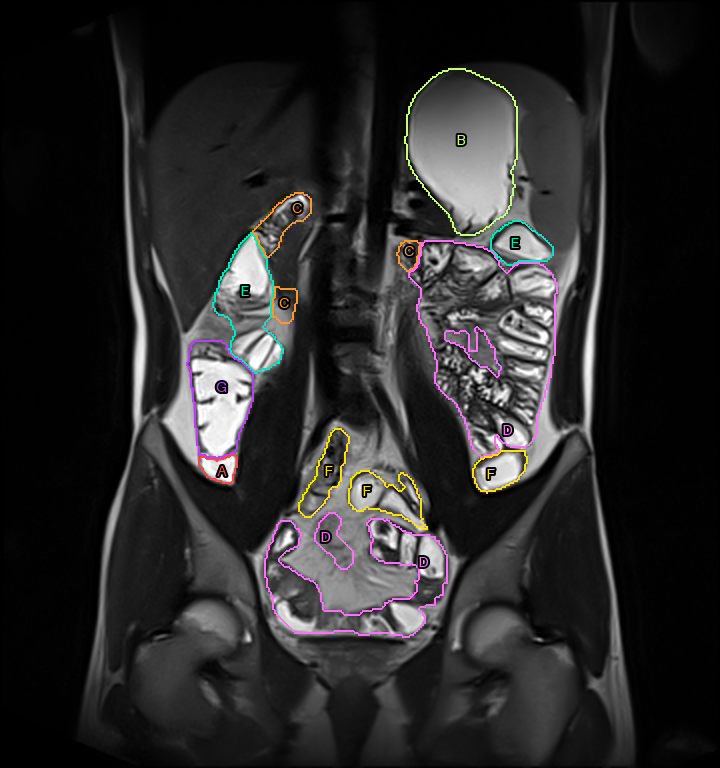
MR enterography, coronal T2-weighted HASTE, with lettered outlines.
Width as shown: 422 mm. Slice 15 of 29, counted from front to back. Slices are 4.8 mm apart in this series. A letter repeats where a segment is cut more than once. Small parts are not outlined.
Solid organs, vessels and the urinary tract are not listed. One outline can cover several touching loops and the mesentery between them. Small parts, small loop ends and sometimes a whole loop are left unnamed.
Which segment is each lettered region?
A: cecum
B: stomach
C: duodenum
D: jejunum/ileum
E: transverse colon
F: sigmoid colon
G: ascending colon